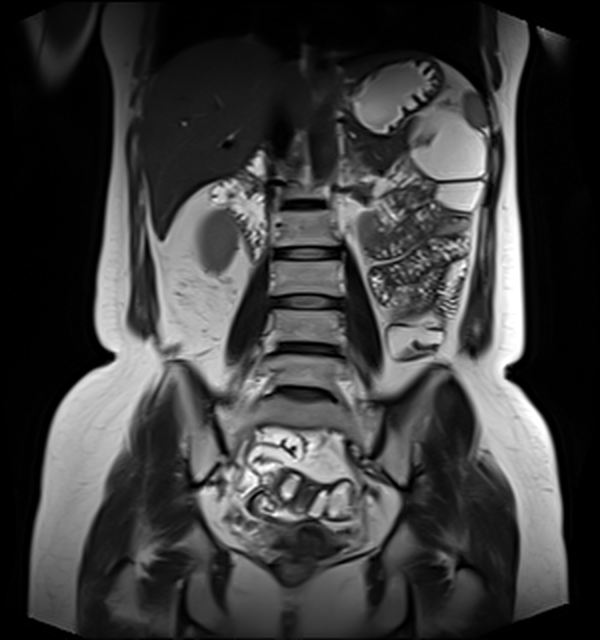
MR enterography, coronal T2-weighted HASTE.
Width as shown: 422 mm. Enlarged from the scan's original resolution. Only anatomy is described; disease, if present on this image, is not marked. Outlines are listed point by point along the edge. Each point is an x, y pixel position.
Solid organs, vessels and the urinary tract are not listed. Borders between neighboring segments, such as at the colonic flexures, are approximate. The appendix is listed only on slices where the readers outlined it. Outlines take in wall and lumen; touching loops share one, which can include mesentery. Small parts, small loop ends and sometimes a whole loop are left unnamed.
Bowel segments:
- Stomach: outline 402,58 433,60 443,72 443,87 427,107 410,113 395,131 389,135 372,135 346,113 342,98 348,88 366,74 382,64
- Duodenum: outline 258,148 267,156 267,177 257,186 267,214 267,241 259,259 252,263 244,251 236,220 229,211 214,205 208,192 212,184 235,176
- Small intestine (jejunum and ileum): outline 262,426 291,428 309,442 309,449 301,459 284,463 273,476 271,491 283,506 273,517 250,515 238,493 238,482 246,467 246,452 254,443 254,432; outline 400,160 411,162 418,172 433,182 433,197 440,206 456,214 467,214 469,218 467,273 459,292 457,311 451,319 444,319 433,309 405,321 396,319 389,309 376,301 368,285 368,270 376,263 370,257 370,250 382,241 376,219 378,198 388,187 384,179 386,172
- Transverse colon: outline 430,112 445,112 449,114 449,119 425,143 414,143 414,122
- Descending colon: outline 428,310 441,314 445,320 443,343 425,357 413,361 394,361 388,353 384,339 386,326 390,322 411,320; outline 450,116 461,116 485,134 485,185 479,203 471,213 456,213 440,205 434,197 434,182 418,171 410,159 412,146 425,144
- Sigmoid colon: outline 280,468 299,470 320,484 349,478 355,488 353,517 347,521 312,519 284,507 272,491 274,476
- Rectum: outline 282,556 301,558 309,566 309,573 297,583 284,583 272,567 274,558